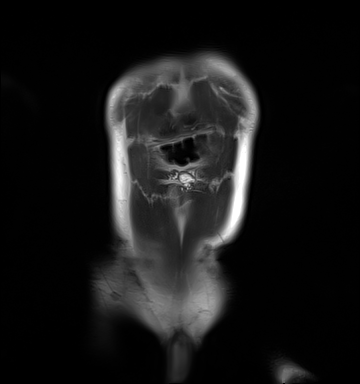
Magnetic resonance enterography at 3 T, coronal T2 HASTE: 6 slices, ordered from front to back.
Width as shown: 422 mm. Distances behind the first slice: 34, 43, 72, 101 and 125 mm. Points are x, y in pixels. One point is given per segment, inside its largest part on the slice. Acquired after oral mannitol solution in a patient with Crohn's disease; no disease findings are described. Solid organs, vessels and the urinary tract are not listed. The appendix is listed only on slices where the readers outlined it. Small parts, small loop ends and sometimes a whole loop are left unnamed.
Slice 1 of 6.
Stomach (186, 124), small intestine (183, 177), transverse colon (190, 150).
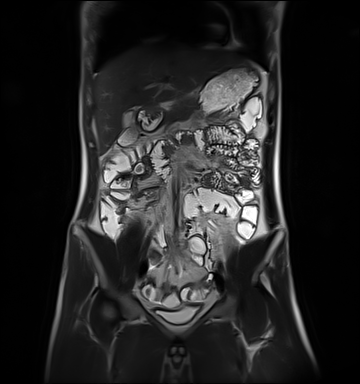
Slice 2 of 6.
Stomach (223, 93), small intestine (250, 194), cecum (110, 222), ascending colon (119, 191), transverse colon (118, 163), descending colon (249, 216), sigmoid colon (205, 200).
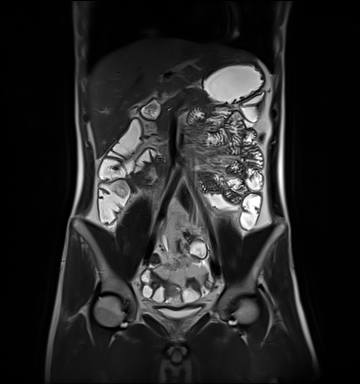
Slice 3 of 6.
Stomach (233, 83), duodenum (196, 117), small intestine (250, 184), cecum (109, 220), ascending colon (128, 143), transverse colon (251, 109), descending colon (251, 205), sigmoid colon (218, 200).
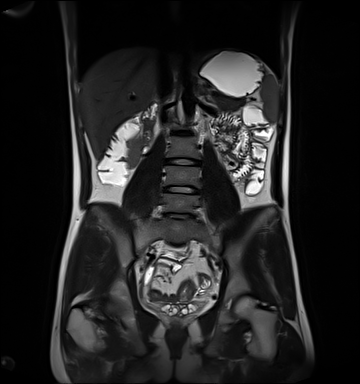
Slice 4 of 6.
Stomach (237, 74), duodenum (149, 116), small intestine (244, 168), ascending colon (112, 169), descending colon (261, 132), sigmoid colon (181, 257).
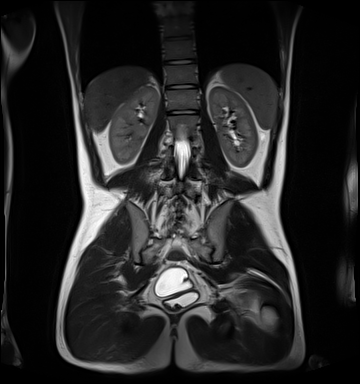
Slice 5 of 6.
Rectum (173, 285).
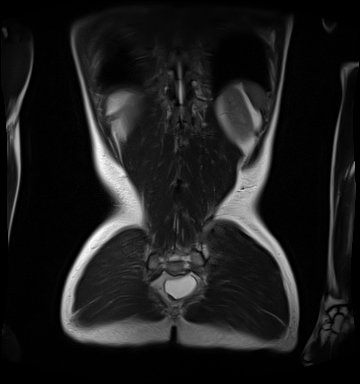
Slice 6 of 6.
Rectum (178, 288).
In order along the tract: stomach on slices 1, 2, 3 and 4; duodenum on slices 3 and 4; small intestine on slices 1, 2, 3 and 4; cecum on slices 2 and 3; ascending colon on slices 2, 3 and 4; transverse colon on slices 1, 2 and 3; descending colon on slices 2, 3 and 4; sigmoid colon on slices 2, 3 and 4; rectum on slices 5 and 6.